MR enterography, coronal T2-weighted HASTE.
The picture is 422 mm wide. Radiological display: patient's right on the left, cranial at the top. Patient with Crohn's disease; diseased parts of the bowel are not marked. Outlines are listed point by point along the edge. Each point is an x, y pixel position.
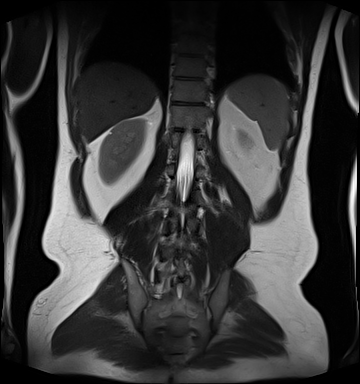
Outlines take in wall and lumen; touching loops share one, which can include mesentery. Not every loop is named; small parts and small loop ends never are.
No stomach, small bowel, colon or rectum is identified on this slice.